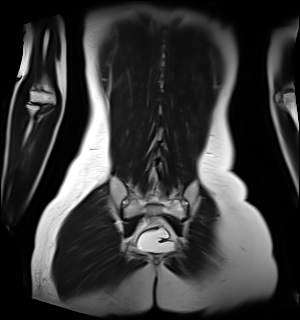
Bowel MRI (enterography), T2-weighted, coronal plane.
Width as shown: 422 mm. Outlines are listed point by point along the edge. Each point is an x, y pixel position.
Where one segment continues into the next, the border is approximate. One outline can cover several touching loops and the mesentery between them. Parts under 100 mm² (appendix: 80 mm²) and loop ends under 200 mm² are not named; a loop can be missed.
This slice shows the rectum.
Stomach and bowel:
- Rectum: outline (156, 226) (163, 226) (169, 232) (169, 239) (175, 244) (175, 249) (173, 251) (155, 254) (141, 251) (137, 248) (136, 240) (138, 235) (143, 230)